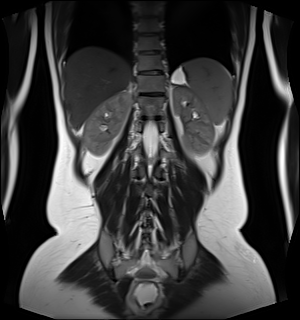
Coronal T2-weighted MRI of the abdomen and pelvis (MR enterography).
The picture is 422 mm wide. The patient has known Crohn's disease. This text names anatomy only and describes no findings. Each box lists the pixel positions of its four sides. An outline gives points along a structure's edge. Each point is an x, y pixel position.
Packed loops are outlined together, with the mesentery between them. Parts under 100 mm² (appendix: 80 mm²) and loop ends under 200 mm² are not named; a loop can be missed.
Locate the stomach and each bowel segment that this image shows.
Seen on this image: the stomach on the patient's left and the rectum.
The stomach lies at box left=170, top=66, right=187, bottom=85.
Rectum: box left=132, top=281, right=159, bottom=307.